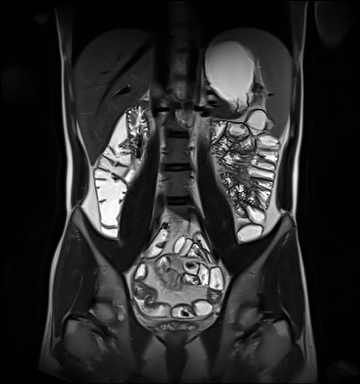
MR enterography, coronal T2-weighted HASTE.
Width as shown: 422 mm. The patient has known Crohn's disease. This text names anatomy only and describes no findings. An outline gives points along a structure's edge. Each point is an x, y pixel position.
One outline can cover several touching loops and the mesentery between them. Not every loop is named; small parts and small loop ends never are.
The slice passes through the stomach to the left of the midline, the duodenum to the right of the midline, the small intestine on both sides of the midline, the ascending colon to the right of the midline, the transverse colon to the right of the midline, the descending colon to the left of the midline and the sigmoid colon on both sides of the midline.
The stomach occupies outline 224,39 238,40 248,47 254,56 256,67 252,87 253,98 248,107 242,112 232,110 224,101 218,98 209,87 204,76 203,61 205,49 210,44.
The duodenum lies at outline 145,96 148,96 150,99 149,108 146,112 149,123 149,135 144,156 142,160 137,160 133,158 129,149 124,113.
The small intestine lies in 2 separate regions: outline 161,252 162,255 170,254 171,267 178,273 179,277 183,274 181,265 184,261 198,262 208,269 218,267 223,272 225,283 219,290 221,294 220,302 217,305 212,305 212,311 209,314 194,313 192,318 175,318 169,315 151,317 142,314 138,310 136,299 132,294 130,278 131,276 133,277 134,269 140,261 144,262 148,268 148,274 142,278 141,281 156,289 156,302 167,303 170,308 181,304 189,305 194,300 206,298 206,290 209,288 204,282 199,286 197,284 184,283 180,280 182,286 179,289 169,288 163,283 156,273 154,258; outline 212,120 242,122 256,141 262,134 274,136 279,141 275,179 266,205 267,216 261,222 256,222 249,218 242,221 238,221 237,219 235,209 226,193 226,186 220,179 220,174 225,170 225,168 218,164 210,152 209,125, not counting the area inside outline 247,166 247,171 248,172 248,173 249,174 249,175 248,175 248,174 246,172 246,168 247,167.
The ascending colon lies at outline 113,132 118,136 121,144 129,150 133,161 125,175 127,191 119,214 118,226 117,228 101,228 92,173.
The transverse colon occupies outline 122,115 123,115 125,122 128,148 122,144 119,136 113,131 118,119.
The descending colon lies at outline 254,109 262,110 266,117 266,121 265,128 263,130 264,132 253,136 245,123 245,120 248,114.
The sigmoid colon appears in 3 parts: outline 162,223 166,223 169,226 168,239 166,240 165,246 158,255 153,258 145,258 143,254 146,250 146,246 151,241 158,227; outline 196,234 201,235 203,240 210,249 210,255 213,261 210,261 209,265 193,255 173,253 174,243 180,235 189,239 193,244; outline 243,221 248,221 260,228 263,227 262,233 258,237 249,241 238,241 236,238 236,232 240,222.